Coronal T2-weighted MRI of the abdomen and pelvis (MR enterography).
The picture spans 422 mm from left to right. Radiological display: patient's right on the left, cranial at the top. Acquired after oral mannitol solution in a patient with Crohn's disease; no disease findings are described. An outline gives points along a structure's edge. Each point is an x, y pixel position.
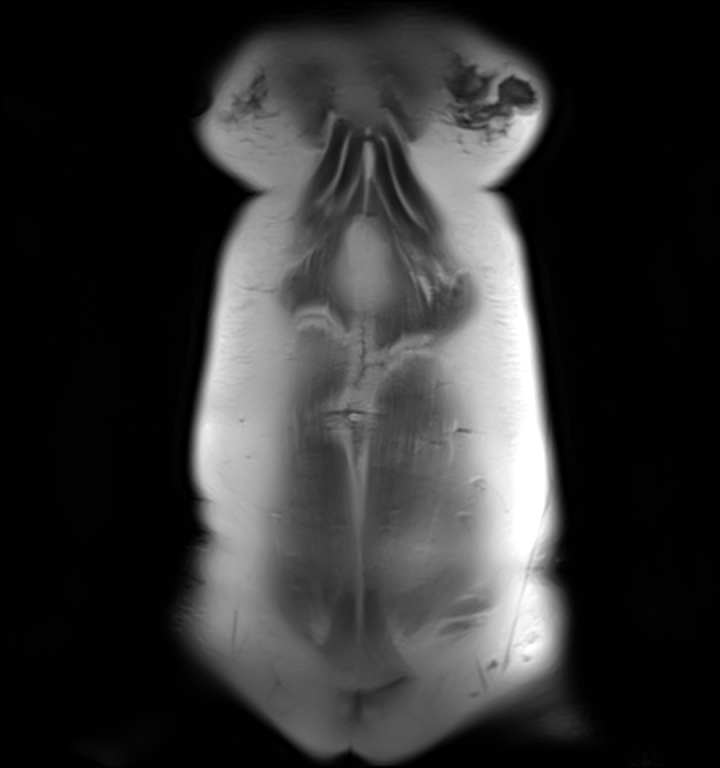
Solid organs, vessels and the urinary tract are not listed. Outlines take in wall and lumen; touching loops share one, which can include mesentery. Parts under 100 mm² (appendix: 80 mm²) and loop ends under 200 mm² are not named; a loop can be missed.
None of the segments from stomach to rectum is seen here.